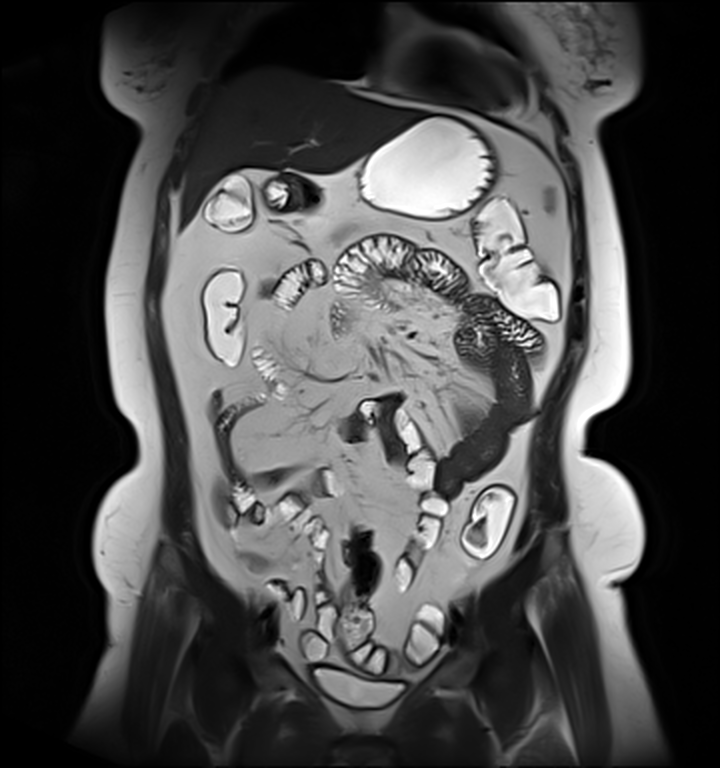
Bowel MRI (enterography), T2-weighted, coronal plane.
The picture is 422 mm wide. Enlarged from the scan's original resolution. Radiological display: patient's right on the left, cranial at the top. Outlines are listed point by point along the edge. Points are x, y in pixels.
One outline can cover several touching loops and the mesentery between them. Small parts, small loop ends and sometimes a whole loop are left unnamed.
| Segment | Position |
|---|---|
| stomach | outline 280,170 291,170 317,182 325,192 321,209 285,215 270,213 262,199 262,184 264,178; outline 440,112 463,116 485,132 501,162 501,175 491,195 449,221 416,221 364,205 356,189 356,170 362,160 402,126 |
| small intestine | outline 254,346 265,348 277,362 283,379 289,384 289,395 285,399 266,399 261,407 244,413 229,432 229,445 244,474 280,466 307,466 273,491 256,493 255,499 265,502 271,510 272,504 286,490 299,490 307,496 309,507 325,520 325,527 331,532 323,571 331,578 337,594 337,619 329,655 319,663 304,657 296,643 300,632 314,627 314,570 318,564 310,555 310,538 302,533 296,539 281,519 263,531 256,531 247,517 238,517 237,539 241,545 236,547 230,543 228,528 220,519 222,498 230,497 230,480 220,467 220,454 206,419 206,400 218,388 223,390 224,408 240,398 264,393 266,382 252,363; outline 240,550 257,552 265,556 271,565 263,573 252,573 250,564 238,555; outline 372,232 405,236 416,246 443,250 465,270 472,292 489,292 508,312 535,326 545,338 543,353 527,354 533,372 535,417 513,432 501,465 485,479 468,483 463,495 451,502 443,535 427,552 417,577 403,593 396,589 394,564 416,525 416,500 420,494 406,485 403,471 386,463 375,429 367,430 363,443 342,443 336,437 336,420 372,394 403,390 407,394 403,407 421,426 423,437 439,458 462,437 458,402 465,400 485,414 494,397 494,382 456,357 452,336 462,323 460,312 419,281 386,273 381,267 374,269 369,276 371,289 393,307 378,311 356,299 347,329 339,335 330,327 328,310 334,300 346,294 334,291 331,279 325,285 310,285 303,299 291,309 274,307 264,295 292,264 317,258 331,270 348,244; outline 268,576 283,578 290,590 300,584 305,588 307,613 303,619 294,621 290,612 266,589 264,580; outline 318,466 329,466 337,474 343,486 341,497 322,497 316,491 |
| transverse colon | outline 220,266 237,266 245,276 245,291 237,307 239,317 247,322 247,335 243,357 235,367 226,367 212,357 204,341 200,292 208,276; outline 228,172 247,176 255,186 255,217 245,233 226,233 208,225 204,219 206,198 220,176 |
| descending colon | outline 492,196 505,196 519,208 527,232 523,247 533,248 545,275 559,284 559,323 524,319 508,311 476,273 482,260 476,257 470,222 476,210 |
| sigmoid colon | outline 352,524 373,530 373,549 381,560 381,577 369,598 375,618 375,635 371,638 374,644 401,648 410,631 410,620 422,602 441,606 447,618 437,655 413,673 391,677 364,675 342,659 334,643 340,596 350,575 350,542 344,538 350,535; outline 492,482 509,484 515,490 517,513 497,555 474,559 458,545 458,534 468,519 470,504 |